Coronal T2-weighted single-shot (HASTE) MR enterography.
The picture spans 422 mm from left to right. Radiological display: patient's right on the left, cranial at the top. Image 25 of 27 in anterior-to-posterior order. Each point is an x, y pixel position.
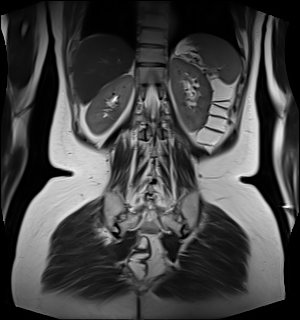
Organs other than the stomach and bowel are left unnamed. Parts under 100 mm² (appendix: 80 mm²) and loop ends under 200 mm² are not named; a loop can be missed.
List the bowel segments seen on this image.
Seen on this image: the stomach to the left of the midline, the descending colon to the left of the midline and the rectum.
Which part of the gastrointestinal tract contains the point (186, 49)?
Stomach.
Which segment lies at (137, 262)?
Rectum.
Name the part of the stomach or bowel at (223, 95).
Descending colon.